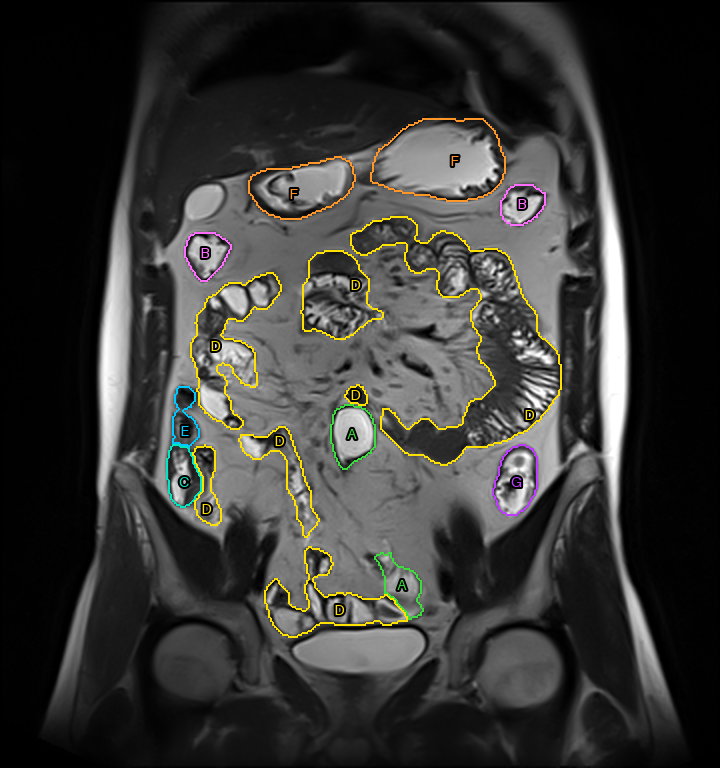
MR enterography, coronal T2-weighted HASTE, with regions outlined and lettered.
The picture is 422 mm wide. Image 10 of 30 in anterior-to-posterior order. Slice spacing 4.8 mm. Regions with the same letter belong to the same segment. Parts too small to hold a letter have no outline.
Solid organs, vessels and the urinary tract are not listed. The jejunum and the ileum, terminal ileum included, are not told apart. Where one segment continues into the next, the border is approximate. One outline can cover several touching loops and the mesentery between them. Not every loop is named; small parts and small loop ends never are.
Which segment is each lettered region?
A: sigmoid colon
B: transverse colon
C: cecum
D: jejunum/ileum
E: ascending colon
F: stomach
G: descending colon